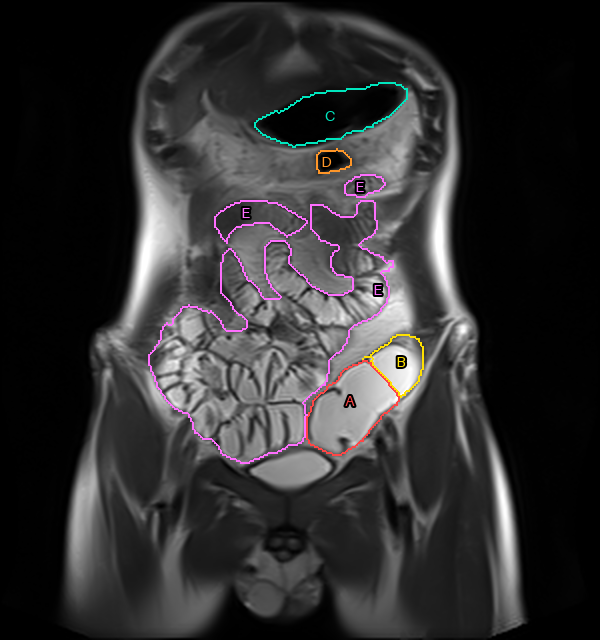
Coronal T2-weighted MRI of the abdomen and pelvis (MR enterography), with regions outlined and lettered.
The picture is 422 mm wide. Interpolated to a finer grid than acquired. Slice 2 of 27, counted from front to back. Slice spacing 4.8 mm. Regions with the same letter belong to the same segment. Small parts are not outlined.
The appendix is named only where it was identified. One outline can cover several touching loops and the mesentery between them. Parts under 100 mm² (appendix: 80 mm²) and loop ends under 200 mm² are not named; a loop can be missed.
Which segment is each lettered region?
A: sigmoid colon
B: descending colon
C: stomach
D: transverse colon
E: small intestine